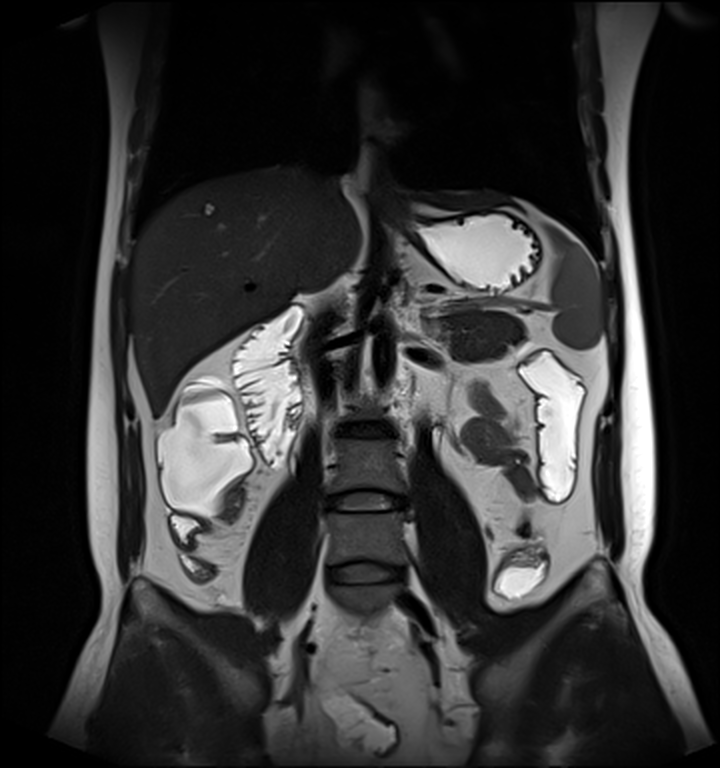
Magnetic resonance enterography at 3 T, coronal T2 HASTE.
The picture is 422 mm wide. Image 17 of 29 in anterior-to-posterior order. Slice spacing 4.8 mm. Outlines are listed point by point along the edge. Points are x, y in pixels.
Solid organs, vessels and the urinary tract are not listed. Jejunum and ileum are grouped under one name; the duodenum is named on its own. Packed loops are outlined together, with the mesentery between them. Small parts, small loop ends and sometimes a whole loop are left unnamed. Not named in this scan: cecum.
The slice passes through the stomach to the left of the midline, the duodenum to the right of the midline, the small intestine on both sides of the midline, the ascending colon to the right of the midline, the descending colon to the left of the midline and the rectum.
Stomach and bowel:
- Stomach: outline 478,210 515,214 535,230 543,250 539,269 529,279 495,297 452,283 406,235 408,226 416,220
- Duodenum: outline 290,302 303,304 307,312 291,348 303,392 303,423 295,442 295,469 276,471 262,461 246,429 244,408 232,385 230,360 252,328
- Small intestine: outline 168,510 199,514 202,520 213,526 213,533 196,533 197,549 184,551 168,529 164,515; outline 180,554 193,554 215,564 217,575 207,583 194,583 182,569; outline 240,480 245,482 247,505 239,521 228,525 218,515 226,499 222,496 227,496; outline 478,380 489,384 507,417 519,426 519,447 529,454 539,488 539,497 531,503 520,501 497,467 478,465 458,445 462,424 476,415 468,403 468,388; outline 522,516 529,518 533,531 541,536 541,543 528,543 516,535 516,526
- Ascending colon: outline 200,374 213,374 221,380 223,389 233,398 239,429 255,456 255,467 245,481 240,479 227,495 222,495 225,499 221,507 203,519 195,511 172,511 166,507 154,463 156,434 168,425 182,386
- Descending colon: outline 530,542 547,548 547,577 529,595 517,601 498,597 492,591 496,566 506,552; outline 534,348 553,350 581,376 587,388 579,420 577,479 569,499 559,505 544,501 540,495 534,394 516,373 518,360
- Rectum: outline 332,692 349,692 393,720 401,734 397,749 383,759 372,759 348,745 322,709 322,700